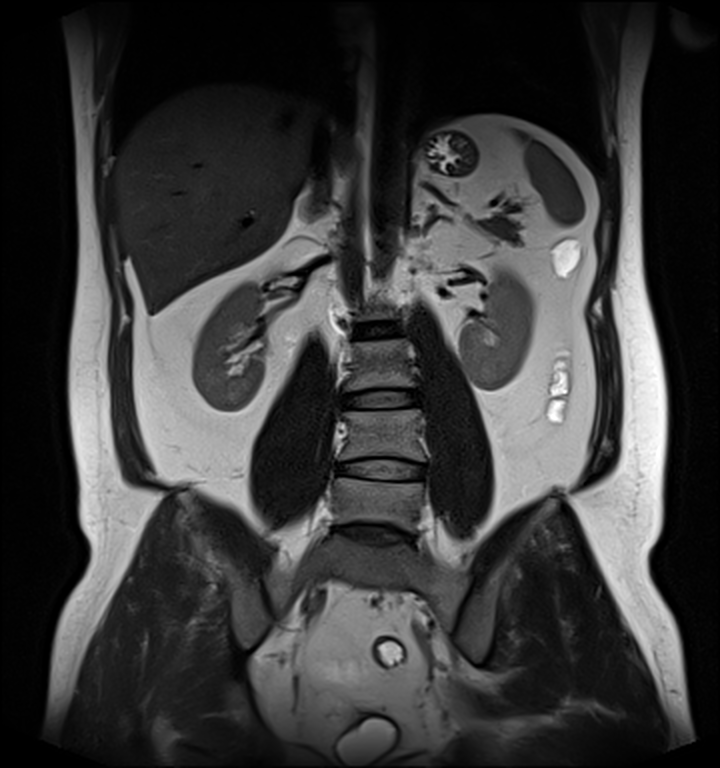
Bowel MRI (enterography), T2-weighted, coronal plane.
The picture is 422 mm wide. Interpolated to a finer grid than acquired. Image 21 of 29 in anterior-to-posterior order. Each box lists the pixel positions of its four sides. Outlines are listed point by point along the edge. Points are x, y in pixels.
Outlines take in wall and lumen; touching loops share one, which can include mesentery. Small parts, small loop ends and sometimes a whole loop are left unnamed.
Seen on this image: the stomach to the left of the midline, the descending colon to the left of the midline and the rectum.
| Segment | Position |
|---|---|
| stomach | box left=422, top=130, right=479, bottom=177 |
| descending colon | box left=544, top=348, right=571, bottom=425; box left=550, top=238, right=581, bottom=277 |
| rectum | box left=332, top=712, right=401, bottom=767; box left=372, top=636, right=407, bottom=669 |